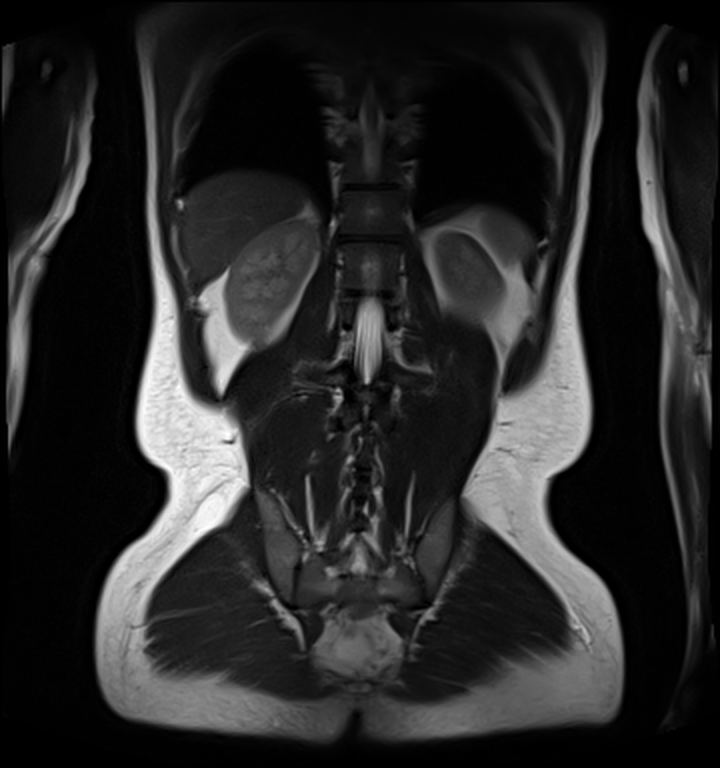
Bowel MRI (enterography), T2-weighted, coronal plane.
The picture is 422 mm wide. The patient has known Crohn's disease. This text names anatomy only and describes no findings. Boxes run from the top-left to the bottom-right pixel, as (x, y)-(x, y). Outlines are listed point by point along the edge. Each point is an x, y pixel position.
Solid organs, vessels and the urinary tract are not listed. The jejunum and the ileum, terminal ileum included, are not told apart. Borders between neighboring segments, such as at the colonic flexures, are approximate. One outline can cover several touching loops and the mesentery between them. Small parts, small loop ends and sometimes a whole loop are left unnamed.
Seen on this image: the rectum.
The rectum is seen at box (334, 632)-(371, 671).